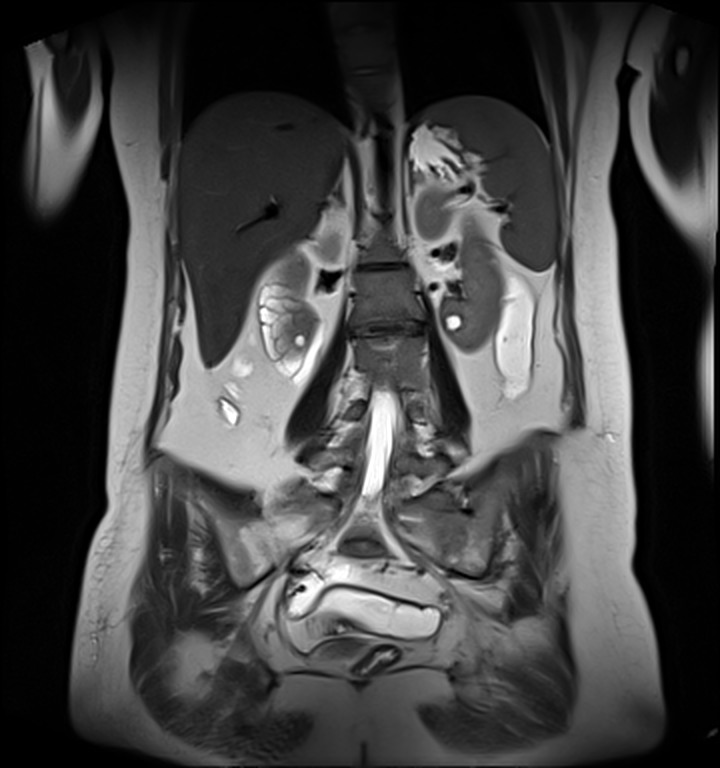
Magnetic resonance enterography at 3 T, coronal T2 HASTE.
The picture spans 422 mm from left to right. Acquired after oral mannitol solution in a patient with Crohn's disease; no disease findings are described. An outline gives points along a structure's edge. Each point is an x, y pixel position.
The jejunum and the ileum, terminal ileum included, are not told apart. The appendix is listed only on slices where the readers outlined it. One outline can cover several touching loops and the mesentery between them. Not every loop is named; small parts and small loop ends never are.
Bowel segments:
- Stomach: outline 418,122 445,124 457,132 467,154 467,169 457,183 422,179 410,171 404,157 404,140
- Jejunum/ileum: outline 332,558 345,562 349,573 341,579 328,581 303,619 312,616 337,618 351,633 336,633 323,641 310,641 304,635 304,620 290,619 286,615 288,582 292,576 308,568 319,568
- Ascending colon: outline 234,356 247,358 253,364 253,371 237,380 239,395 235,398 235,405 239,408 239,421 228,425 218,411 216,400 222,393 224,382 232,377 230,362
- Descending colon: outline 508,274 523,276 537,302 533,381 531,387 515,399 508,399 502,393 502,378 492,355 504,278
- Sigmoid colon: outline 336,582 371,588 402,600 433,604 443,612 443,623 429,639 402,641 352,631 337,617 329,615 312,615 306,619 318,594
- Rectum: outline 382,644 399,648 399,661 367,677 350,673 350,668 358,660